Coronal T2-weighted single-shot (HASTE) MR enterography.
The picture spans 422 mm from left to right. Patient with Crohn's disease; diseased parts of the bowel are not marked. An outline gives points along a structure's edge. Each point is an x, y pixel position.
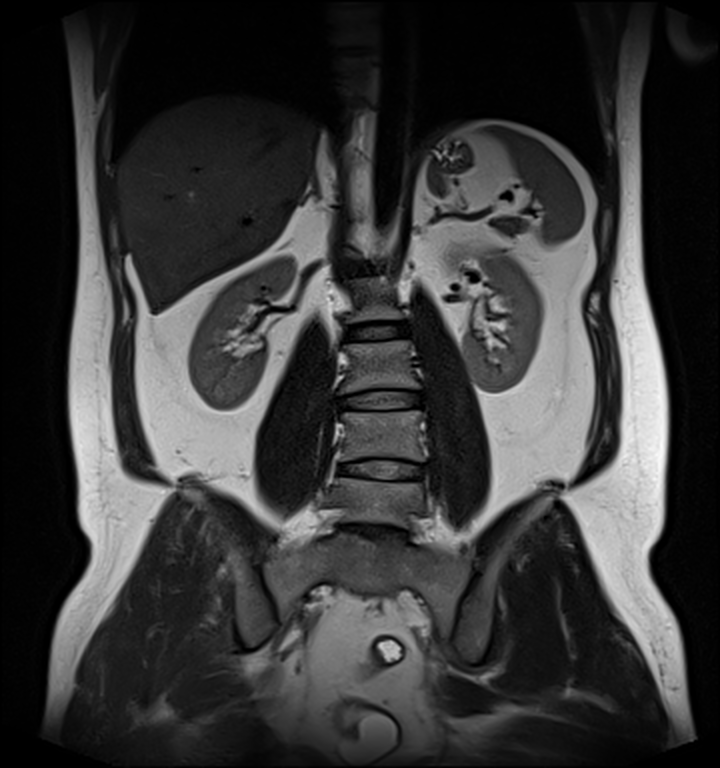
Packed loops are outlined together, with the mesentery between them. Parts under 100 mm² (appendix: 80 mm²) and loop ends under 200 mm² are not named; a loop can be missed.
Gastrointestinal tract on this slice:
- Stomach: outline 442,136 457,136 471,146 473,165 467,171 448,173 432,163 430,146
- Rectum: outline 348,698 359,698 387,710 403,732 395,751 365,767 348,763 338,749 340,732 334,723 334,710; outline 382,634 395,636 403,642 405,657 397,665 373,675 364,675 362,668 370,665 370,644